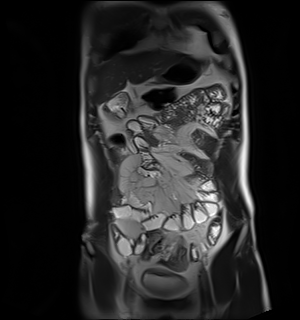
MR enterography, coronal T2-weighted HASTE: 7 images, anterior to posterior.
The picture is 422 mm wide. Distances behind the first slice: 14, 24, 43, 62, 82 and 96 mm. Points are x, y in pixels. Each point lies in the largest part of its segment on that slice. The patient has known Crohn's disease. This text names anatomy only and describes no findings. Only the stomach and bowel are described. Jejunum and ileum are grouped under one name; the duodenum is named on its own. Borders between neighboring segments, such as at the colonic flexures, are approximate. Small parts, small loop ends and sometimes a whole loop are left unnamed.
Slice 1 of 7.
Stomach (185, 71), small intestine (211, 197), ascending colon (112, 108), transverse colon (156, 98), sigmoid colon (214, 230).
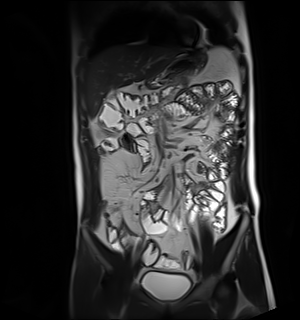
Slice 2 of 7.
Stomach (193, 63), small intestine (214, 205), ascending colon (111, 119), transverse colon (133, 105), sigmoid colon (152, 257).
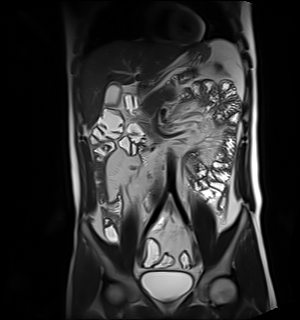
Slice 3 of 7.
Stomach (200, 54), duodenum (186, 94), small intestine (207, 193), ascending colon (111, 124), transverse colon (183, 78), sigmoid colon (150, 258).
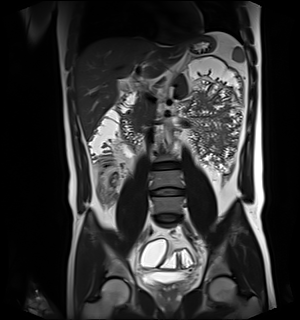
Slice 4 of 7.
Stomach (202, 44), duodenum (125, 105), small intestine (216, 173), cecum (105, 194), ascending colon (99, 148), transverse colon (211, 65), descending colon (231, 79), sigmoid colon (152, 254).
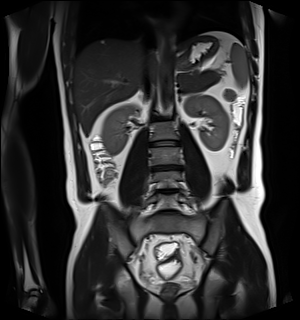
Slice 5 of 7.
Stomach (205, 47), cecum (104, 177), ascending colon (102, 160), transverse colon (206, 65), descending colon (237, 109), sigmoid colon (164, 250), rectum (167, 271).
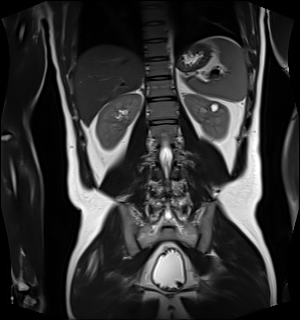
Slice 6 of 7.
Stomach (196, 57), sigmoid colon (172, 249), rectum (170, 271).
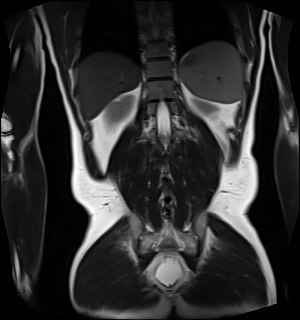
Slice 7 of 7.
Rectum (169, 272).
Summary: stomach on slices 1, 2, 3, 4, 5 and 6; duodenum on slices 3 and 4; small intestine on slices 1, 2, 3 and 4; cecum on slices 4 and 5; ascending colon on slices 1, 2, 3, 4 and 5; transverse colon on slices 1, 2, 3, 4 and 5; descending colon on slices 4 and 5; sigmoid colon on slices 1, 2, 3, 4, 5 and 6; rectum on slices 5, 6 and 7.